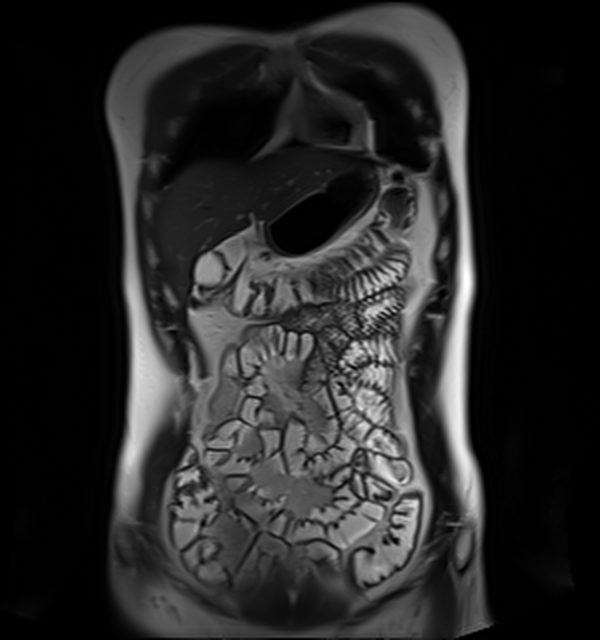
Coronal T2-weighted single-shot (HASTE) MR enterography.
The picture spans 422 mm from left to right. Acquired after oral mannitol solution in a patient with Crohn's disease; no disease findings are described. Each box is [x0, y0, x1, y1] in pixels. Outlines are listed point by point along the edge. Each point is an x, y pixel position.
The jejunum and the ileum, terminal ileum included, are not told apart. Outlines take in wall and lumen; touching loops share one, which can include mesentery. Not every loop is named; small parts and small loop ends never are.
This slice shows the stomach, the jejunum/ileum on both sides of the midline, the cecum on the patient's right, the ascending colon on the patient's right, the transverse colon on both sides of the midline and the sigmoid colon on the patient's left.
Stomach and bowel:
- Stomach: outline 356,162 369,162 375,166 379,191 373,205 341,237 327,247 301,257 278,255 266,245 266,222
- Jejunum/ileum: outline 400,246 407,248 411,258 407,275 401,280 409,295 401,310 401,333 397,340 399,361 395,366 395,383 389,401 393,408 391,431 405,442 407,459 413,468 411,481 397,490 387,504 383,519 367,535 341,552 341,567 335,575 322,575 312,565 311,577 292,583 290,572 302,563 298,554 292,551 277,575 243,589 212,587 198,581 184,567 180,552 172,545 168,533 168,504 174,495 174,484 203,490 208,485 204,468 209,474 221,511 217,519 205,528 205,533 221,544 219,559 230,574 234,573 248,547 238,524 226,515 234,494 226,487 224,476 204,461 202,434 206,428 218,423 210,413 210,398 220,383 220,356 224,348 228,344 239,344 244,328 250,324 281,320 304,306 325,302 328,298 322,293 314,273 324,262 341,258 354,268 365,268, not counting the area inside outline 274,358 301,364 297,391 313,400 321,410 325,421 319,431 310,431 306,422 295,413 284,417 268,407 268,384 262,368 and outline 262,460 269,460 280,474 287,474 292,478 309,476 318,486 329,488 329,503 310,507 305,517 294,517 286,507 285,495 268,497 266,490 254,483 250,472
- Cecum: box [174, 444, 207, 489]
- Ascending colon: box [190, 286, 227, 309]
- Transverse colon: outline 234,234 245,238 245,267 256,278 265,280 276,274 313,272 321,293 327,299 273,319 232,315 228,311 226,296 208,284 219,280 226,269 224,258 216,253 218,242; outline 396,166 405,170 417,186 415,221 403,241 392,245 387,253 369,265 362,263 354,267 344,257 344,252 360,239 364,228 376,215 378,202 386,189 388,172
- Sigmoid colon: outline 412,490 423,494 423,513 411,559 401,571 383,583 361,593 356,591 346,575 350,552 358,546 375,544 386,533 398,498